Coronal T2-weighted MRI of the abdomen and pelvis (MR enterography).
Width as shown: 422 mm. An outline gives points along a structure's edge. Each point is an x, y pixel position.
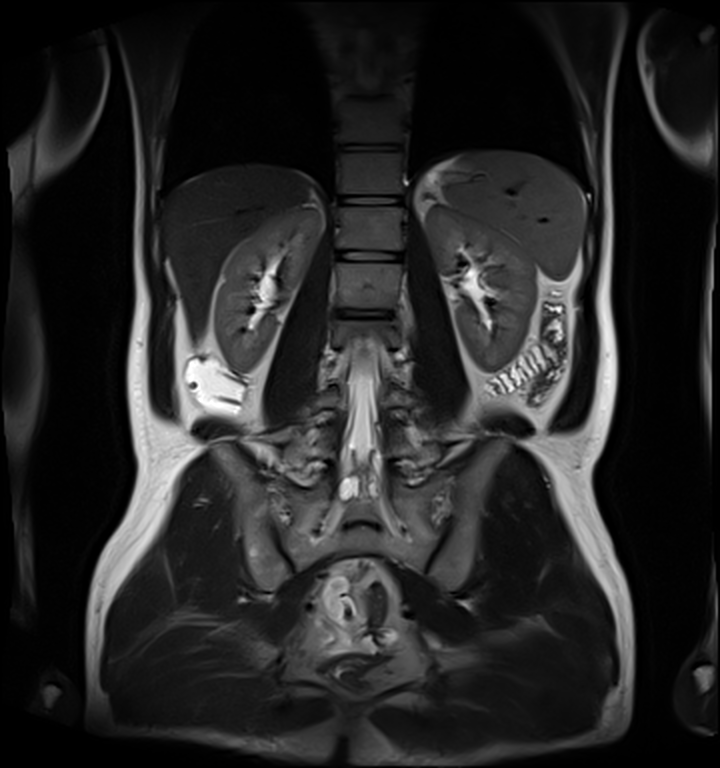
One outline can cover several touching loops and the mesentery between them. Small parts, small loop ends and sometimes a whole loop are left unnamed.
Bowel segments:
- Small intestine (jejunum and ileum): outline 338,574 349,580 349,595 357,608 355,621 347,627 338,627 326,617 320,597 328,578; outline 364,628 372,632 391,630 397,634 397,639 383,653 368,655 362,653 356,643; outline 534,344 549,356 549,367 521,393 490,395 486,391 486,382
- Ascending colon: outline 204,350 215,352 247,382 247,395 237,415 216,415 202,409 184,385 184,362 190,354
- Descending colon: outline 550,288 559,290 565,306 565,369 545,401 539,407 530,407 526,403 528,392 534,380 552,365 550,360 556,355 553,349 546,351 538,343 540,306
- Rectum: outline 342,654 383,656 383,661 363,676 371,684 369,691 350,693 316,671 324,660; outline 376,580 385,586 389,605 383,623 379,627 370,627 362,594